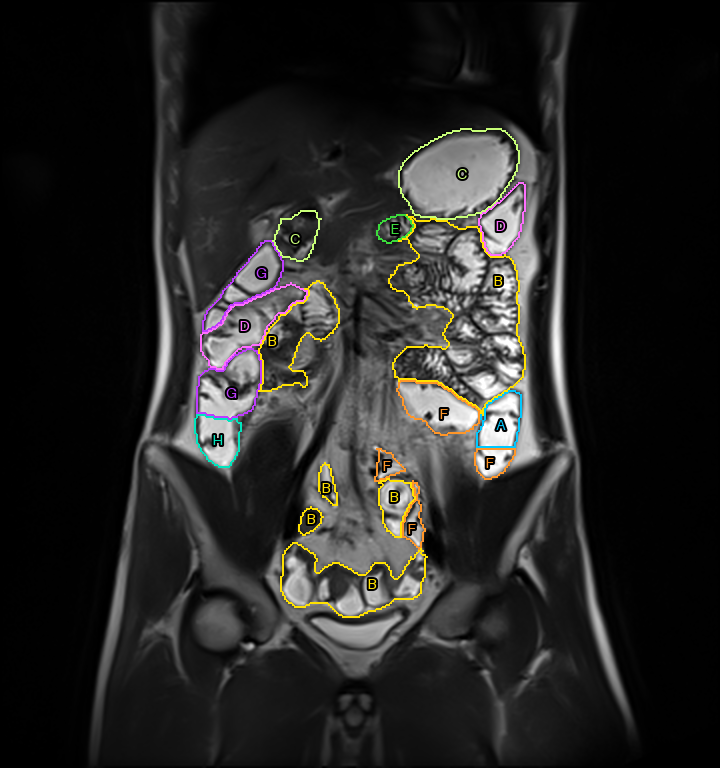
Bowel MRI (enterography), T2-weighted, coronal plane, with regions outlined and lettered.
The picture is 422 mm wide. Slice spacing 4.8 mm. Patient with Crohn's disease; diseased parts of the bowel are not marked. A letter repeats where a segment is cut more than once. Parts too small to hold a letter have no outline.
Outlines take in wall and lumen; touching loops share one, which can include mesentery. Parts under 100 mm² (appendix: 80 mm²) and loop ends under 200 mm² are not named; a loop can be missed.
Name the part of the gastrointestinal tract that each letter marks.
A: descending colon
B: small intestine
C: stomach
D: transverse colon
E: duodenum
F: sigmoid colon
G: ascending colon
H: cecum